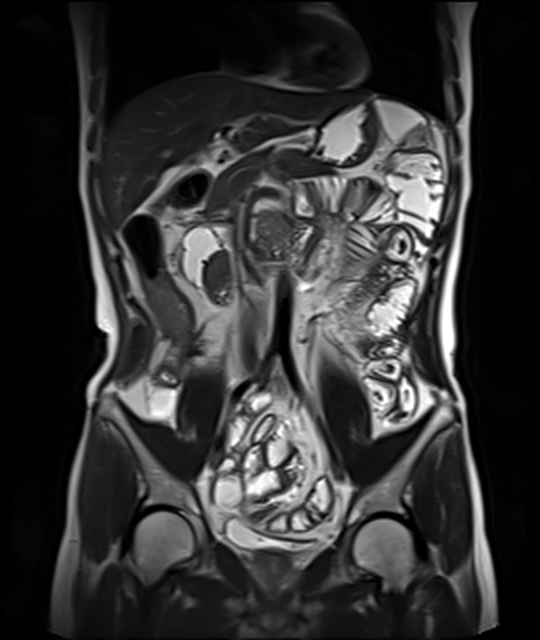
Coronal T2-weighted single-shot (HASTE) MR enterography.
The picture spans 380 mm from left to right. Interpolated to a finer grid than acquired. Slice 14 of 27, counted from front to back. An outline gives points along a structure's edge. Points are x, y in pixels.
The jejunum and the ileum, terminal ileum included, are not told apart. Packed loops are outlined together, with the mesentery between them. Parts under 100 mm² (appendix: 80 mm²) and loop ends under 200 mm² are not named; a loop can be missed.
Seen on this image: the stomach on both sides of the midline, the duodenum on the patient's right, the small bowel on both sides of the midline, the cecum on the patient's right, the ascending colon on the patient's right, the transverse colon on both sides of the midline, the descending colon on the patient's left and the sigmoid colon.
The stomach appears in 2 parts: outline 192,172 199,178 201,201 189,209 176,209 166,192 174,182; outline 360,100 373,102 377,120 375,145 369,157 359,165 334,167 322,161 314,151 316,128 336,110.
The duodenum is seen at outline 198,170 207,170 211,174 209,191 203,197 200,195 200,178 194,173.
Small bowel, 5 separate parts: outline 170,348 177,348 181,354 173,364 175,375 181,382 181,391 177,394 173,415 169,419 156,419 148,413 146,392 154,385 152,374 164,361 164,354; outline 218,250 225,250 231,258 231,301 227,305 212,303 204,289 206,266; outline 260,390 271,394 271,405 263,413 273,414 278,422 291,422 289,437 297,447 281,462 289,477 279,493 263,499 246,499 237,507 220,507 210,499 210,484 214,468 224,455 226,428 242,409 246,398, not counting the area inside outline 252,426 253,429 249,434 249,443 243,449 238,449 238,446 242,443 242,440 246,437 246,434 250,431 250,428 and outline 248,462 257,464 257,467 259,468 257,477 254,477 253,479 244,477 244,474 242,473 244,464 247,464; outline 266,210 281,210 297,220 293,243 285,255 280,255 256,237 260,212; outline 328,174 344,178 367,176 379,182 395,202 395,219 427,240 427,253 413,268 417,291 401,332 405,340 399,356 403,381 395,386 395,395 383,404 381,413 370,405 366,388 362,385 362,366 356,351 356,340 364,329 364,314 370,302 367,299 358,301 352,294 358,280 366,273 368,260 354,257 346,247 346,226 350,220 344,215 341,205 335,215 318,213 298,217 296,213 298,182 306,176.
The cecum is seen at outline 186,322 193,324 191,353 182,355 164,337 164,328 177,328.
The ascending colon occupies outline 144,212 149,212 153,221 159,224 163,263 169,266 175,283 185,294 195,314 193,323 186,321 177,327 162,327 154,323 148,311 148,298 136,277 124,239 126,222.
The transverse colon appears in 2 parts: outline 216,220 227,220 233,226 233,245 229,249 218,249 207,262 203,272 203,291 196,295 186,287 180,275 180,240 194,224; outline 378,98 395,100 423,112 429,120 433,145 429,149 388,155 394,146 386,139 378,123 374,107.
The descending colon lies in 2 separate regions: outline 430,148 441,158 445,207 435,235 428,239 396,219 396,200 378,164 390,154; outline 402,362 411,370 417,384 417,409 411,419 402,419 392,425 384,412 396,399 396,388 404,381.
Sigmoid colon, 2 separate parts: outline 294,448 299,448 305,458 305,481 295,497 278,505 275,511 270,511 267,517 255,523 240,515 240,502 263,500 284,491 290,474 282,467 282,462; outline 320,476 329,478 335,492 331,513 319,525 303,533 272,531 268,527 268,520 276,514 291,512 297,508.